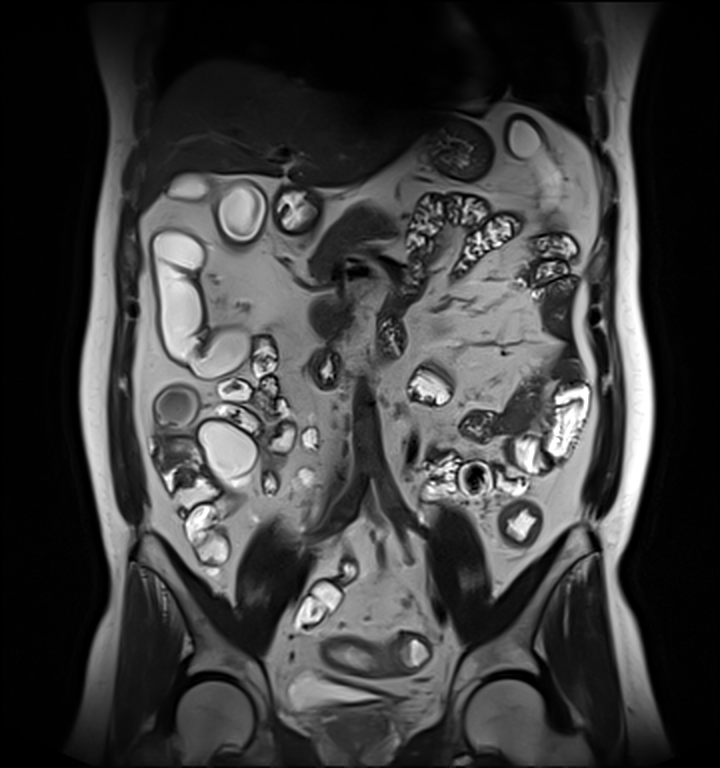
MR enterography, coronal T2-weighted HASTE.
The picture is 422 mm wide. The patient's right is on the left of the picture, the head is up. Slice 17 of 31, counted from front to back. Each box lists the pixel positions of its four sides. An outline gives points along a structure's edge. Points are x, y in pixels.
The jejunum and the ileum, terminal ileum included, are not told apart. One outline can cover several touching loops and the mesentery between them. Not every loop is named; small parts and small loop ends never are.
This slice shows the stomach on both sides of the midline, the duodenum on both sides of the midline, the small bowel on both sides of the midline, the cecum to the right of the midline, the ascending colon to the right of the midline, the transverse colon on both sides of the midline and the sigmoid colon.
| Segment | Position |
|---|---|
| stomach | box left=270, top=184, right=323, bottom=237; box left=426, top=116, right=495, bottom=183 |
| duodenum | box left=308, top=348, right=341, bottom=389; outline (434, 240) (439, 244) (439, 255) (429, 268) (429, 281) (401, 318) (405, 328) (403, 351) (388, 359) (376, 345) (376, 314) (388, 296) (404, 291) (408, 252) (419, 252) |
| small bowel | outline (262, 332) (271, 334) (277, 342) (277, 377) (297, 429) (313, 424) (319, 430) (319, 447) (310, 451) (295, 444) (279, 468) (279, 491) (275, 495) (262, 493) (262, 460) (255, 464) (249, 483) (241, 490) (241, 505) (221, 522) (231, 542) (231, 555) (217, 575) (210, 575) (196, 559) (182, 527) (182, 520) (188, 515) (186, 506) (215, 500) (222, 493) (222, 486) (202, 459) (194, 432) (218, 401) (218, 378) (241, 376) (254, 381) (248, 358) (252, 336); outline (344, 556) (353, 556) (359, 562) (357, 579) (345, 588) (341, 605) (331, 615) (313, 629) (298, 633) (292, 627) (292, 618) (300, 600) (314, 580) (333, 576); outline (424, 192) (479, 194) (494, 210) (513, 210) (523, 214) (525, 227) (517, 237) (484, 255) (465, 277) (452, 279) (450, 270) (466, 235) (463, 227) (446, 225) (439, 232) (437, 241) (434, 239) (419, 251) (408, 251) (404, 243) (404, 228); box left=406, top=362, right=455, bottom=407; outline (546, 216) (559, 220) (561, 227) (579, 242) (579, 259) (573, 266) (577, 289) (571, 327) (591, 390) (587, 421) (567, 461) (543, 477) (534, 477) (527, 493) (519, 499) (496, 497) (479, 505) (457, 501) (422, 503) (420, 488) (426, 479) (424, 456) (428, 448) (451, 448) (464, 458) (501, 462) (501, 437) (483, 445) (474, 443) (460, 435) (458, 422) (474, 408) (501, 410) (516, 386) (545, 366) (560, 349) (560, 342) (542, 331) (540, 310) (530, 292) (514, 285) (518, 270) (532, 259) (528, 238) (544, 229) |
| cecum | outline (160, 436) (191, 436) (197, 440) (203, 463) (221, 486) (215, 499) (188, 507) (182, 503) (181, 495) (172, 499) (166, 493) (152, 463) (152, 448) |
| ascending colon | box left=152, top=382, right=201, bottom=431; box left=212, top=180, right=267, bottom=249 |
| transverse colon | outline (160, 228) (185, 230) (197, 236) (207, 250) (207, 261) (199, 274) (207, 325) (241, 326) (251, 334) (249, 357) (233, 373) (204, 381) (168, 361) (156, 333) (156, 298) (148, 253) (150, 236); outline (514, 112) (525, 112) (539, 122) (559, 162) (565, 178) (563, 195) (553, 203) (538, 199) (534, 170) (529, 163) (514, 159) (504, 147) (504, 122) |
| sigmoid colon | box left=318, top=630, right=433, bottom=679; box left=498, top=500, right=543, bottom=547 |